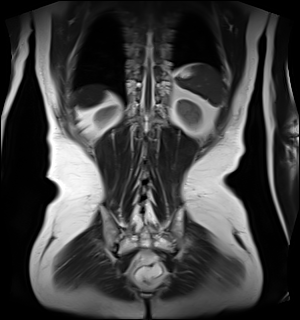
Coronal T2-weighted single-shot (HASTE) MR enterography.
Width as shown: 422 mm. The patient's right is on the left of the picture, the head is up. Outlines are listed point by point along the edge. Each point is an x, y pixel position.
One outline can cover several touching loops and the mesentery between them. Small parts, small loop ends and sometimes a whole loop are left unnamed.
Seen on this image: the stomach to the left of the midline and the rectum.
{"stomach": "outline (184, 66) (189, 67) (190, 76) (185, 78) (175, 77) (174, 75)", "rectum": "outline (154, 262) (161, 266) (162, 273) (155, 278) (152, 278) (148, 282) (137, 282) (134, 279) (134, 272) (136, 269) (140, 266) (148, 265)"}